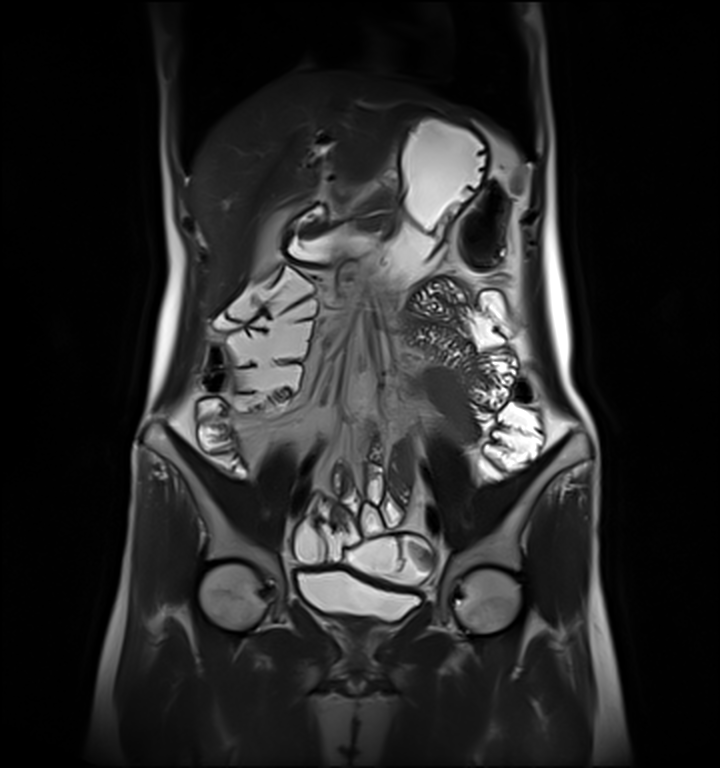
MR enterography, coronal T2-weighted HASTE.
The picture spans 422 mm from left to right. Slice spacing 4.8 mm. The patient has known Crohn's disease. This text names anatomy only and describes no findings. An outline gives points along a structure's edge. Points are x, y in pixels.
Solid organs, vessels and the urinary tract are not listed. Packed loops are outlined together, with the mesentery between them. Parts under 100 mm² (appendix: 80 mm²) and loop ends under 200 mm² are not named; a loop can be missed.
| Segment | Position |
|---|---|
| stomach | outline (426, 114) (471, 124) (485, 136) (491, 152) (483, 185) (447, 228) (441, 265) (407, 289) (388, 289) (368, 281) (373, 251) (359, 259) (340, 257) (323, 269) (286, 259) (280, 251) (284, 230) (299, 232) (328, 222) (349, 222) (360, 230) (388, 227) (400, 211) (398, 148) (408, 128) |
| duodenum | outline (314, 200) (327, 202) (327, 223) (310, 225) (299, 231) (284, 229) (286, 222) (296, 212) |
| small intestine | outline (212, 396) (221, 396) (229, 404) (225, 425) (233, 428) (239, 436) (239, 451) (249, 464) (249, 477) (245, 481) (230, 477) (212, 463) (196, 441) (194, 404) (200, 398); outline (376, 442) (383, 448) (386, 464) (400, 442) (405, 442) (413, 460) (415, 477) (405, 521) (393, 531) (362, 541) (349, 552) (347, 563) (298, 563) (290, 549) (290, 534) (304, 515) (310, 496) (318, 490) (332, 495) (330, 472) (336, 462) (343, 462) (351, 470) (355, 487) (361, 490) (362, 466) (370, 446); outline (438, 274) (459, 276) (477, 292) (467, 316) (467, 329) (477, 351) (489, 352) (511, 344) (519, 356) (519, 377) (513, 391) (497, 410) (493, 427) (483, 435) (476, 431) (464, 388) (432, 381) (426, 375) (430, 362) (406, 343) (402, 333) (402, 306) (408, 294) |
| ascending colon | outline (206, 324) (211, 324) (223, 336) (223, 345) (235, 366) (243, 393) (234, 395) (226, 389) (216, 397) (205, 387) (198, 387) (198, 368) (208, 341) (204, 333) |
| transverse colon | outline (280, 262) (311, 276) (317, 286) (319, 313) (311, 349) (303, 362) (301, 387) (281, 409) (236, 413) (232, 400) (237, 400) (244, 390) (224, 345) (224, 336) (210, 322) (250, 280) (271, 274); outline (486, 180) (495, 180) (511, 198) (505, 228) (505, 261) (491, 272) (511, 276) (511, 281) (505, 282) (507, 287) (501, 288) (511, 306) (511, 323) (503, 324) (505, 341) (501, 347) (482, 351) (474, 345) (468, 316) (478, 290) (488, 285) (480, 280) (492, 274) (476, 273) (464, 265) (458, 255) (456, 236) (460, 218) |
| descending colon | outline (518, 378) (527, 378) (535, 388) (545, 443) (539, 457) (521, 471) (510, 473) (501, 481) (480, 481) (480, 446) (486, 443) (496, 414) (514, 391) |
| sigmoid colon | outline (402, 530) (425, 536) (435, 548) (437, 563) (421, 585) (400, 585) (348, 563) (350, 552) (362, 542) |